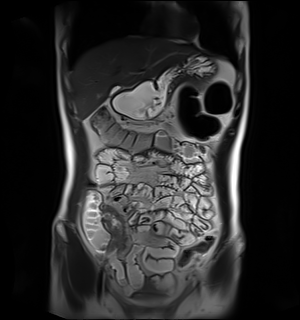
Coronal T2-weighted MRI of the abdomen and pelvis (MR enterography): 5 slices, ordered from front to back.
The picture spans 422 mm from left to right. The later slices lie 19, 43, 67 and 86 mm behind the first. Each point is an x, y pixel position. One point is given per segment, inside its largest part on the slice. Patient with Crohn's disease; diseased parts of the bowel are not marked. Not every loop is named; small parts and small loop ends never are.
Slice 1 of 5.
Stomach (147, 100), jejunum/ileum (199, 167), cecum (98, 238), ascending colon (93, 197), transverse colon (111, 133), sigmoid colon (204, 245).
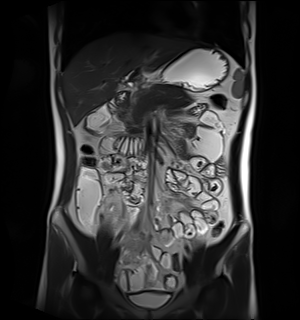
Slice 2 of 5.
Stomach (198, 70), duodenum (130, 146), jejunum/ileum (203, 231), appendix (102, 216), cecum (87, 218), ascending colon (89, 194), transverse colon (208, 142), sigmoid colon (217, 229).
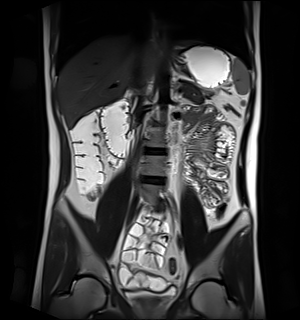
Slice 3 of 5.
Stomach (210, 67), duodenum (115, 120), jejunum/ileum (229, 140), appendix (90, 198), ascending colon (88, 167), transverse colon (89, 122), descending colon (220, 211), sigmoid colon (172, 265).
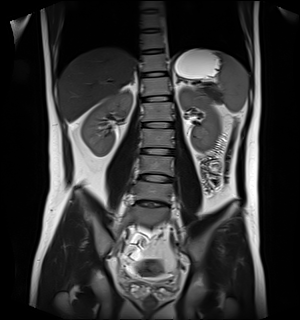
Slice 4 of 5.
Stomach (196, 64), jejunum/ileum (214, 169), descending colon (234, 133), sigmoid colon (148, 268), rectum (150, 301).
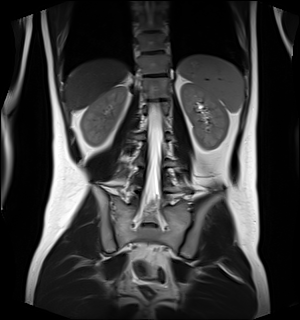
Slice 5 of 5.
Sigmoid colon (141, 268), rectum (147, 293).
In order along the tract: stomach (slices 1, 2, 3 and 4); duodenum (slices 2 and 3); jejunum/ileum (slices 1, 2, 3 and 4); appendix (slices 2 and 3); cecum (slices 1 and 2); ascending colon (slices 1, 2 and 3); transverse colon (slices 1, 2 and 3); descending colon (slices 3 and 4); sigmoid colon (slices 1, 2, 3, 4 and 5); rectum (slices 4 and 5).